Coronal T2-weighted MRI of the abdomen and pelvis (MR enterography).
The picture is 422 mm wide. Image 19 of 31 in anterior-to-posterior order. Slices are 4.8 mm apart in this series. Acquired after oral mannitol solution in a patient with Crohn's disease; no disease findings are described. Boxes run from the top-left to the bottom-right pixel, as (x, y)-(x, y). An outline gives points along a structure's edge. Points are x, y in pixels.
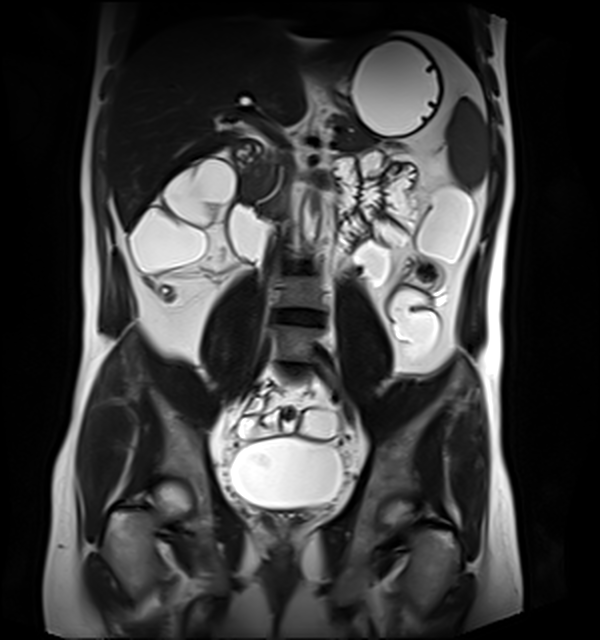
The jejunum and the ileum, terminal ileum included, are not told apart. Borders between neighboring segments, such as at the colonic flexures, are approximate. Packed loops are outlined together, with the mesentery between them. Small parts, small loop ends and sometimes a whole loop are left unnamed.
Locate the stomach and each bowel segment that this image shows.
The slice passes through the stomach on both sides of the midline, the duodenum on both sides of the midline, the small intestine (jejunum and ileum) on both sides of the midline, the appendix to the right of the midline, the ascending colon to the right of the midline, the descending colon to the left of the midline, the sigmoid colon and the rectum.
The stomach lies in 2 separate regions: box (230, 138)-(265, 173); box (330, 34)-(445, 141).
The duodenum appears in 2 parts: box (222, 198)-(275, 271); box (330, 152)-(361, 227).
The small intestine (jejunum and ileum) lies in 3 separate regions: outline (268, 366) (277, 370) (283, 387) (271, 392) (265, 409) (284, 404) (295, 406) (299, 412) (297, 429) (291, 437) (272, 437) (261, 443) (242, 441) (234, 435) (234, 422) (252, 401) (254, 392) (260, 387) (258, 376); outline (370, 148) (379, 150) (392, 162) (411, 164) (415, 170) (411, 235) (409, 241) (401, 245) (390, 245) (373, 235) (366, 235) (351, 253) (346, 253) (336, 245) (332, 236) (356, 215) (360, 207) (360, 156); outline (418, 256) (433, 258) (443, 266) (447, 303) (441, 309) (432, 307) (434, 296) (431, 293) (417, 285) (400, 281) (404, 264) (410, 258).
Appendix: outline (140, 272) (145, 272) (156, 284) (171, 284) (177, 292) (177, 299) (171, 305) (164, 305) (163, 299) (140, 283).
The ascending colon lies at outline (210, 156) (231, 160) (233, 169) (239, 174) (239, 187) (219, 208) (217, 221) (209, 228) (211, 239) (205, 255) (161, 277) (150, 277) (145, 271) (138, 273) (130, 263) (126, 247) (130, 230) (150, 198) (180, 168).
The descending colon lies in 2 separate regions: outline (398, 282) (417, 286) (431, 294) (433, 305) (427, 309) (410, 309) (405, 313) (398, 313) (388, 321) (382, 313) (382, 304) (388, 290); box (412, 186)-(477, 265).
The sigmoid colon appears in 3 parts: box (296, 406)-(343, 443); box (350, 236)-(395, 289); box (390, 308)-(445, 361).
The rectum lies at box (266, 540)-(293, 563).